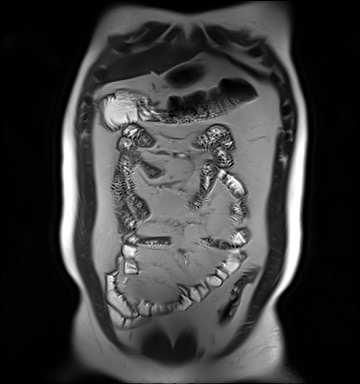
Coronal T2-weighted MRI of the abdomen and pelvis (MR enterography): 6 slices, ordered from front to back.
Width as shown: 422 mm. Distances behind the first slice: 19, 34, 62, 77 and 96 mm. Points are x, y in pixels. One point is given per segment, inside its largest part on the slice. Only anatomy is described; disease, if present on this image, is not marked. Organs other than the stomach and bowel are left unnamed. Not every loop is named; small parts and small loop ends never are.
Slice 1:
Stomach (183, 77), small intestine (jejunum and ileum) (131, 250), transverse colon (118, 109), sigmoid colon (225, 315).
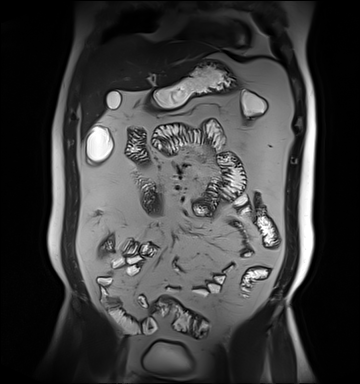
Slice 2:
Stomach (209, 77), small intestine (jejunum and ileum) (241, 200), ascending colon (99, 146), transverse colon (251, 103), descending colon (271, 240), sigmoid colon (188, 322).
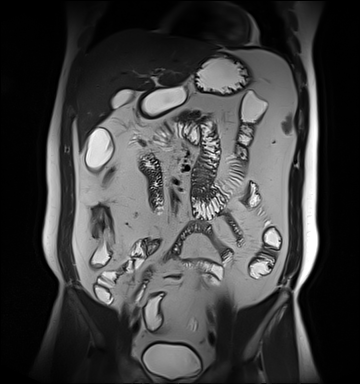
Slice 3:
Stomach (225, 75), small intestine (jejunum and ileum) (214, 268), cecum (97, 224), ascending colon (101, 145), transverse colon (250, 99), descending colon (265, 259), sigmoid colon (153, 318).
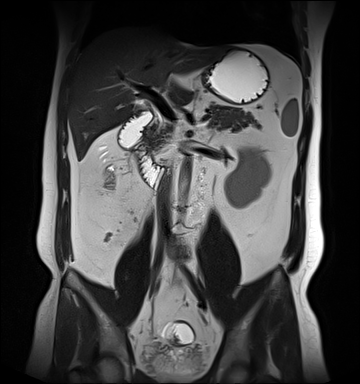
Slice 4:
Stomach (240, 77), duodenum (129, 137), cecum (110, 184), ascending colon (102, 150), sigmoid colon (179, 333).
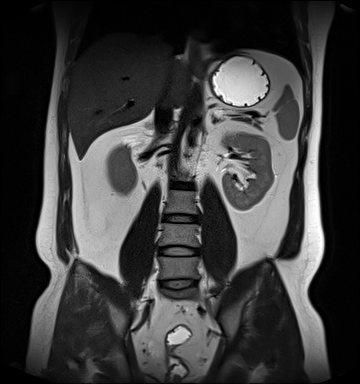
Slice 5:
Stomach (240, 81), duodenum (132, 140), sigmoid colon (179, 335), rectum (177, 370).
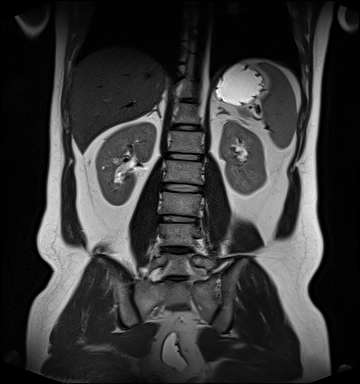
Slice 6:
Stomach (239, 84), rectum (171, 355).
In order along the tract: stomach on slices 1, 2, 3, 4, 5 and 6; duodenum on slices 4 and 5; small intestine (jejunum and ileum) on slices 1, 2 and 3; cecum on slices 3 and 4; ascending colon on slices 2, 3 and 4; transverse colon on slices 1, 2 and 3; descending colon on slices 2 and 3; sigmoid colon on slices 1, 2, 3, 4 and 5; rectum on slices 5 and 6.